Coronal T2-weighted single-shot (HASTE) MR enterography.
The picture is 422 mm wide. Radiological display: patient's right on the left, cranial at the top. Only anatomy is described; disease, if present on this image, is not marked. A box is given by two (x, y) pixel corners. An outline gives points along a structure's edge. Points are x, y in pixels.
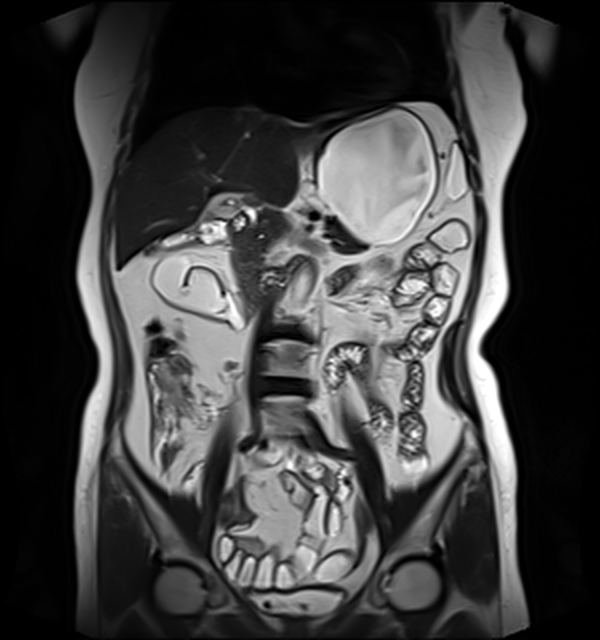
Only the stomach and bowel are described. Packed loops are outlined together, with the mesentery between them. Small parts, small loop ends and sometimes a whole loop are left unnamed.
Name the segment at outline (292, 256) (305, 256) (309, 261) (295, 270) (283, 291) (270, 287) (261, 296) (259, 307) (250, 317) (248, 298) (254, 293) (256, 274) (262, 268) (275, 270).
Duodenum.
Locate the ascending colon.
Box (144, 318)-(193, 397); box (154, 232)-(197, 249).
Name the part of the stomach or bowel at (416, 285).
Jejunum/ileum.
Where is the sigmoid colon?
Box (314, 548)-(359, 581); outline (424, 448) (429, 454) (429, 465) (423, 471) (406, 471) (398, 461) (398, 454) (401, 452) (404, 456) (413, 458).
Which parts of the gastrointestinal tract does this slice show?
Seen on this image: the stomach, the duodenum on both sides of the midline, the jejunum/ileum on both sides of the midline, the cecum to the right of the midline, the ascending colon to the right of the midline, the transverse colon to the right of the midline, the descending colon to the left of the midline and the sigmoid colon.